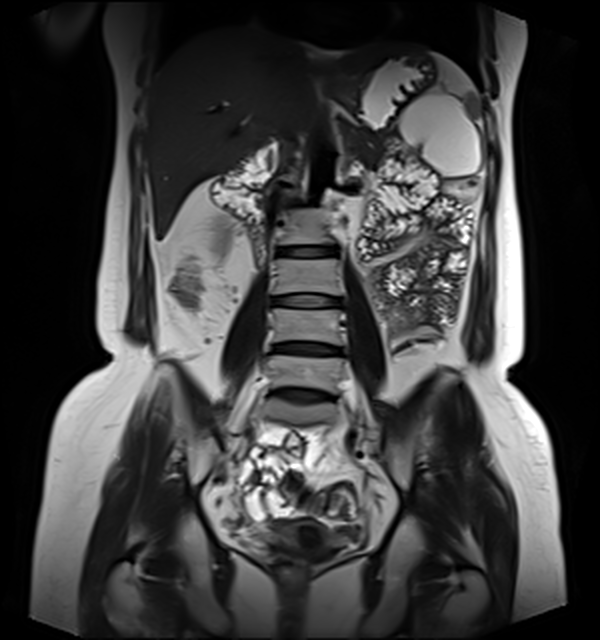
Coronal T2-weighted MRI of the abdomen and pelvis (MR enterography).
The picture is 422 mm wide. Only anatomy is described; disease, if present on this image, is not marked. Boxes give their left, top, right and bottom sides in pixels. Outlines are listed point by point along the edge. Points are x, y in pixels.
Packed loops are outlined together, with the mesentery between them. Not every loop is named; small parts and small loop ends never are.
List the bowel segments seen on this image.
This slice shows the stomach to the left of the midline, the duodenum, the small intestine (jejunum and ileum) on both sides of the midline, the cecum to the right of the midline, the ascending colon to the right of the midline, the transverse colon to the left of the midline, the descending colon to the left of the midline, the sigmoid colon and the rectum.
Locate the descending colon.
Box left=388, top=324, right=447, bottom=371; outline (464, 116) (483, 132) (483, 181) (477, 199) (471, 203) (462, 203) (446, 195) (442, 191) (442, 178) (418, 153) (428, 136).
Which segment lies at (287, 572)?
Rectum.
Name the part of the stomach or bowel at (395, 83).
Stomach.
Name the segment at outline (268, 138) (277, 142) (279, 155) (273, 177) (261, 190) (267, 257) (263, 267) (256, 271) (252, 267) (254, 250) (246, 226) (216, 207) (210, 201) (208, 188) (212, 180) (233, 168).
Duodenum.